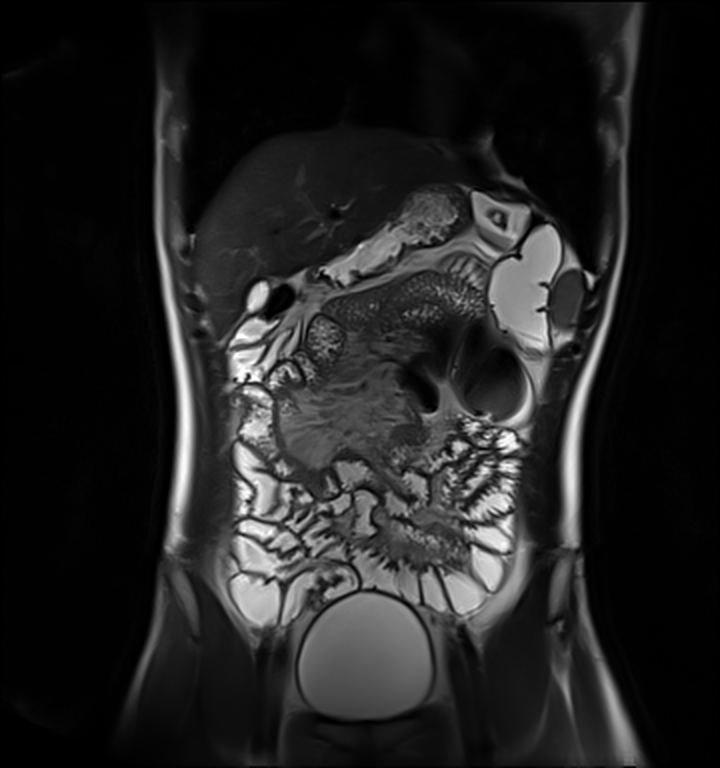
Coronal T2-weighted MRI of the abdomen and pelvis (MR enterography).
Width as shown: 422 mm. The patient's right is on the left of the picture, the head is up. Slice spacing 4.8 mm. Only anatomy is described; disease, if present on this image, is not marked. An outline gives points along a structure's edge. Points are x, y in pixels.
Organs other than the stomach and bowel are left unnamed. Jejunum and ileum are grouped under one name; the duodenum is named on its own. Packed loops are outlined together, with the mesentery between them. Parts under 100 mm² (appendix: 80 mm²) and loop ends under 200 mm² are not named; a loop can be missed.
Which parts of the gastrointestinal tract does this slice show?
Seen on this image: the stomach on both sides of the midline, the small bowel on both sides of the midline, the ascending colon to the right of the midline, the transverse colon on both sides of the midline, the descending colon to the left of the midline and the sigmoid colon.
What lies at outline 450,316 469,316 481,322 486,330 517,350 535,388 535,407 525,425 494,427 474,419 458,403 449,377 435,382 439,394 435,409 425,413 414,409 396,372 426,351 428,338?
Sigmoid colon.
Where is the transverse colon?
Outline 252,312 270,320 285,316 284,326 301,320 303,335 299,345 289,355 280,357 261,381 234,385 226,375 224,344; outline 470,188 494,200 529,200 541,216 521,247 493,265 478,251 480,238 472,221.
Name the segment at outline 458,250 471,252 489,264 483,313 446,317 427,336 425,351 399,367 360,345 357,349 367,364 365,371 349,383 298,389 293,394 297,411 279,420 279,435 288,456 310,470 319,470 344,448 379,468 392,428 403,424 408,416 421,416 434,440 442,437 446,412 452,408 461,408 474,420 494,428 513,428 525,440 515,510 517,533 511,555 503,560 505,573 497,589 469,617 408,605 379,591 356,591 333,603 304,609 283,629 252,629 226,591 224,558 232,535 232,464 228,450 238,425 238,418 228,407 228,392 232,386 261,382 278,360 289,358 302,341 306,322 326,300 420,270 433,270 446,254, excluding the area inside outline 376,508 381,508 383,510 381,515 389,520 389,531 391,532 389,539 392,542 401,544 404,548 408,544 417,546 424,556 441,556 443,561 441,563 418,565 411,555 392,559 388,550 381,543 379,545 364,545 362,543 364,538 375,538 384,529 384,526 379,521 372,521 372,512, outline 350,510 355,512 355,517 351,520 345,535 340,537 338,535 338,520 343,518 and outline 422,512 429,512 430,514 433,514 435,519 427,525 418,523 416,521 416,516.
Small bowel.
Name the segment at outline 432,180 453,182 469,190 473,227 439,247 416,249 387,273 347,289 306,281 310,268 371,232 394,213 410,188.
Stomach.
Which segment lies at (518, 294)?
Descending colon.